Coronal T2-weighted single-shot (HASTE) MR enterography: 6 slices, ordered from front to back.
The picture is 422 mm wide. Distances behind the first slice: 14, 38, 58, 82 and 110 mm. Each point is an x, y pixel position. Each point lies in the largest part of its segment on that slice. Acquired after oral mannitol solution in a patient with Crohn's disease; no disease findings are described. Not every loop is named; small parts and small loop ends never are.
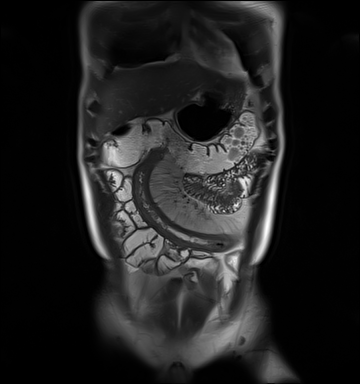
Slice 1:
Stomach (219, 103), small bowel (116, 177), transverse colon (131, 141), descending colon (232, 260), sigmoid colon (207, 276).
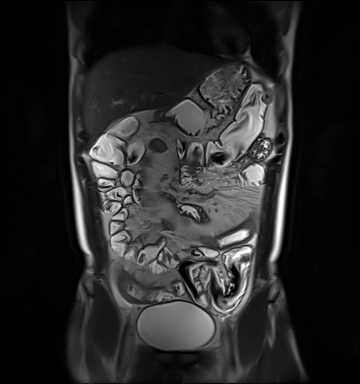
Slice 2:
Stomach (222, 88), small bowel (243, 235), transverse colon (234, 141), descending colon (237, 261), sigmoid colon (204, 278).
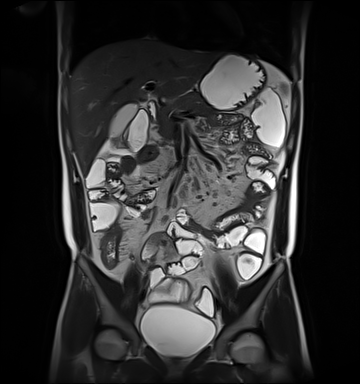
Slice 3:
Stomach (234, 79), duodenum (203, 126), small bowel (271, 182), cecum (96, 227), ascending colon (110, 210), transverse colon (106, 151), descending colon (268, 115), sigmoid colon (176, 290).
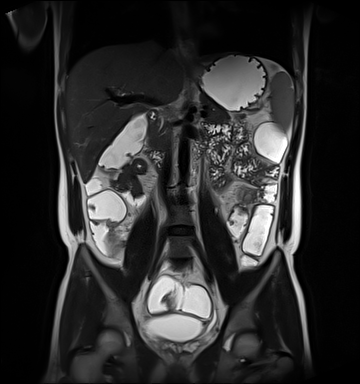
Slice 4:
Stomach (234, 81), duodenum (156, 157), small bowel (273, 188), cecum (105, 241), ascending colon (129, 142), descending colon (258, 230), sigmoid colon (167, 295).
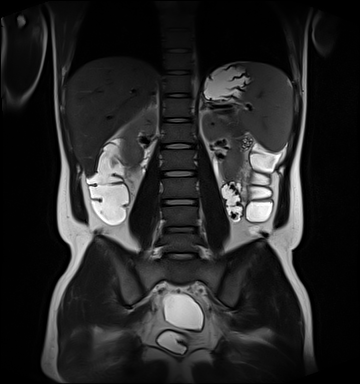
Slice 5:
Stomach (228, 83), small bowel (237, 209), ascending colon (109, 195), descending colon (260, 205), sigmoid colon (168, 297), rectum (184, 312).
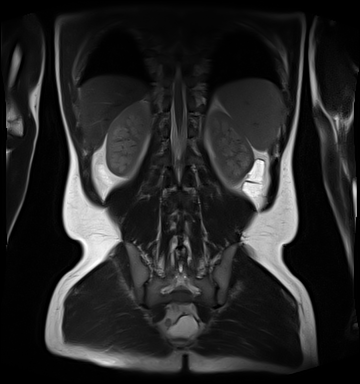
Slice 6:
Descending colon (252, 186), rectum (186, 325).
In order along the tract: stomach (slices 1, 2, 3, 4 and 5); duodenum (slices 3 and 4); small bowel (slices 1, 2, 3, 4 and 5); cecum (slices 3 and 4); ascending colon (slices 3, 4 and 5); transverse colon (slices 1, 2 and 3); descending colon (slices 1, 2, 3, 4, 5 and 6); sigmoid colon (slices 1, 2, 3, 4 and 5); rectum (slices 5 and 6).